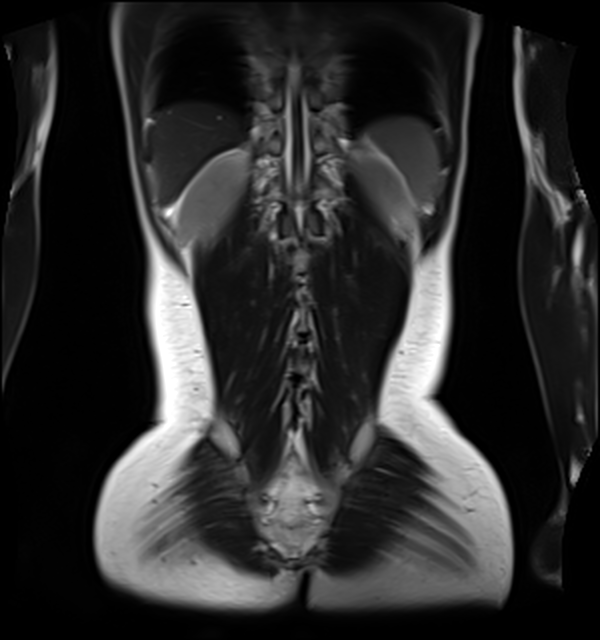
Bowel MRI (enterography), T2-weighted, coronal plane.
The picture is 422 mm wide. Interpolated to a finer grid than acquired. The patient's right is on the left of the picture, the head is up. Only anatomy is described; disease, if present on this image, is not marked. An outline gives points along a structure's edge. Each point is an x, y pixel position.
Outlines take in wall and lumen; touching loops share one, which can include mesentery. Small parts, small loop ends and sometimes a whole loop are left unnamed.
No stomach, small bowel, colon or rectum is identified on this slice.